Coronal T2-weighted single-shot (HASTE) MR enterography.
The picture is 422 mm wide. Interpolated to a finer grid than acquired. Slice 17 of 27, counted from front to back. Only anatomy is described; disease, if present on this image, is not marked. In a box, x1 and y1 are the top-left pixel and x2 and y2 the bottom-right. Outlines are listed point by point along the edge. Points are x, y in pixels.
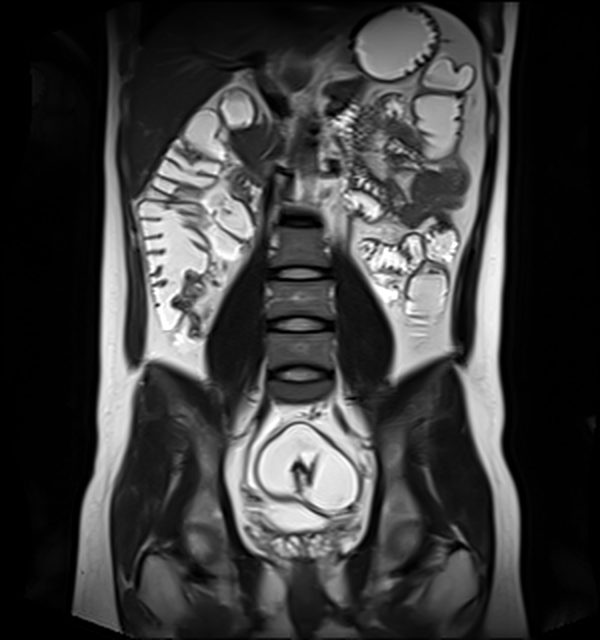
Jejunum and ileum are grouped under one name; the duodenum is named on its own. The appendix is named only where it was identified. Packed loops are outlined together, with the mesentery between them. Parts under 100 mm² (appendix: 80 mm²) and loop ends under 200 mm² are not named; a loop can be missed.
Seen on this image: the stomach on the left side, the duodenum on both sides, the small bowel on both sides, the appendix on the right side, the cecum on the right side, the ascending colon on the right side, the transverse colon on both sides, the descending colon on the left side, the sigmoid colon and the rectum.
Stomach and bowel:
- Stomach: box x1=350 y1=4 x2=439 y2=83
- Duodenum: box x1=216 y1=86 x2=259 y2=131; outline 234,166 259,180 263,186 257,233 250,208 230,193 230,172; outline 350,102 359,106 359,115 353,122 351,134 351,177 347,187 340,193 340,176 346,167 342,159 344,152 332,139 328,122 343,112
- Small bowel: box x1=182 y1=282 x2=205 y2=299; outline 212,186 221,186 241,200 249,208 255,226 255,239 244,243 241,255 229,263 221,253 214,253 210,261 212,248 198,231 210,221 206,208 198,202 206,199 206,190; outline 272,410 277,412 277,425 261,440 253,454 253,483 257,487 252,489 242,481 250,440; outline 386,92 399,92 407,98 413,129 419,134 421,157 428,164 459,158 471,180 461,207 451,212 451,223 459,236 453,259 449,263 424,261 407,276 405,289 399,292 399,297 389,303 376,293 376,282 360,257 358,242 375,238 386,244 397,244 412,230 391,215 368,223 352,215 342,201 342,192 352,177 352,134 354,122 360,115 360,106 354,102 367,102, minus the area inside outline 366,154 379,154 381,156 381,161 387,170 385,183 366,163 364,159, outline 398,170 405,170 406,172 413,170 415,172 409,178 409,183 407,184 409,195 411,196 409,199 406,192 398,185 398,182 394,181 394,174 and outline 430,220 431,220 431,225 427,229 420,229 426,222 429,222
- Appendix: outline 206,308 209,313 201,318 203,320 203,335 199,339 192,339 188,335 190,318 186,317 186,314 188,310 201,314
- Cecum: box x1=150 y1=278 x2=191 y2=339
- Ascending colon: box x1=136 y1=136 x2=225 y2=283
- Transverse colon: box x1=176 y1=108 x2=221 y2=139; box x1=418 y1=54 x2=475 y2=93
- Descending colon: box x1=404 y1=262 x2=449 y2=339; box x1=412 y1=90 x2=465 y2=163
- Sigmoid colon: outline 292,422 311,424 331,438 355,464 361,476 361,493 359,499 341,513 328,515 308,505 300,495 302,486 293,471 268,475 256,469 256,456 262,444
- Rectum: box x1=256 y1=470 x2=301 y2=501